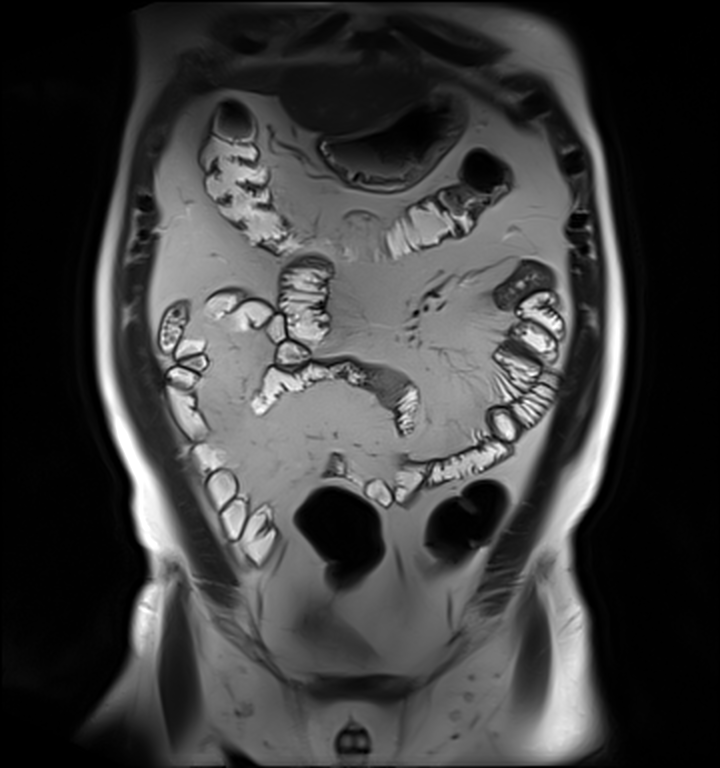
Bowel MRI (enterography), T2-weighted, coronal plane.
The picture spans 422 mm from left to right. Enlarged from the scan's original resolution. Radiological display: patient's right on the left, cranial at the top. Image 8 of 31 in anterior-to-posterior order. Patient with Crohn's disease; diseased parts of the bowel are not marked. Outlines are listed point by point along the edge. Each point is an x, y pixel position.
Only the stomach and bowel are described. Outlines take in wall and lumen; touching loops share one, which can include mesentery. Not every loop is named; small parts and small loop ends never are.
This slice shows the stomach, the small intestine on both sides of the midline, the transverse colon on both sides of the midline and the sigmoid colon on both sides of the midline.
Gastrointestinal tract on this slice:
- Stomach: outline 436,94 461,96 469,106 469,125 455,147 421,183 405,191 370,193 344,185 316,157 314,144 318,138 357,132 412,100
- Small intestine: outline 186,298 191,302 191,321 185,333 209,342 211,367 195,380 195,403 211,424 209,441 217,448 223,465 235,472 239,493 247,498 251,513 262,504 273,510 273,527 279,535 261,565 250,561 239,541 228,543 222,537 218,514 210,509 190,465 188,442 164,405 166,368 158,361 156,330 160,314 170,300; outline 320,250 333,262 333,287 331,299 325,304 331,314 327,339 313,353 318,358 343,356 385,362 411,378 421,390 421,401 417,406 419,425 407,437 398,435 394,416 380,407 367,389 354,389 339,379 326,379 301,391 284,393 267,413 256,415 248,394 262,370 274,361 274,346 266,339 265,331 256,333 245,327 214,323 204,315 204,298 222,286 239,286 252,296 273,302 278,297 274,274 292,256; outline 336,450 341,450 349,460 347,475 343,479 322,479 324,458 328,452; outline 520,258 545,262 559,276 557,291 563,298 561,311 567,322 567,331 557,342 553,364 561,376 559,403 519,438 515,455 505,463 437,489 420,489 405,509 393,501 382,509 364,493 366,480 381,476 391,488 396,483 394,470 402,460 433,460 463,452 474,443 468,432 484,427 482,412 494,401 494,350 506,339 504,328 516,315 515,309 509,313 498,311 490,301 490,292 518,267
- Transverse colon: outline 226,98 245,102 253,112 259,126 255,147 261,152 261,165 269,172 271,193 281,213 306,240 315,242 327,236 335,242 337,251 333,255 323,249 302,249 287,257 272,257 250,245 220,217 202,187 204,174 196,150 202,143 208,118; outline 474,146 483,146 488,152 507,158 515,168 515,185 495,205 488,205 481,212 475,229 465,239 452,239 399,259 376,259 374,250 382,247 380,230 392,216 442,186 453,186 460,179 460,160
- Sigmoid colon: outline 318,486 353,490 381,518 385,555 347,593 332,593 326,587 326,562 292,521 306,494; outline 472,480 497,480 507,490 509,507 503,521 495,535 483,547 474,549 467,561 447,573 422,573 416,563 418,552 423,552 428,562 438,559 424,545 430,510 446,498 459,496